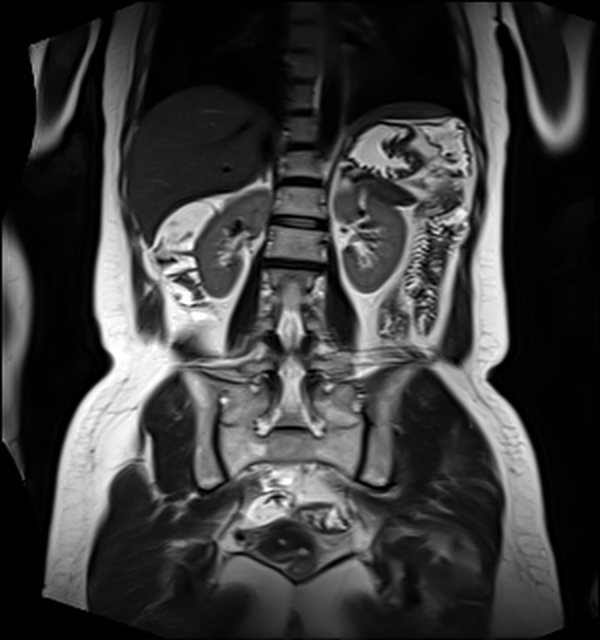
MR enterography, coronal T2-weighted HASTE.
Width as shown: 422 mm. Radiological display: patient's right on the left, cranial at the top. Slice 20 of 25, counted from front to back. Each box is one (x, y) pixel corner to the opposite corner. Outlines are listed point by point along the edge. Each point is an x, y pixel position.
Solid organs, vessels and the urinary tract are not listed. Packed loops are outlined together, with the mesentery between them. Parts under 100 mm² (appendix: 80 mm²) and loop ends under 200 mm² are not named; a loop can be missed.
The stomach is seen at box (344, 120) to (423, 179).
The jejunum/ileum appears in 2 parts: box (246, 470) to (293, 525); outline 446,184 455,184 461,190 463,203 456,203 445,213 432,213 425,223 430,228 451,228 469,222 469,231 439,280 441,293 437,300 439,313 435,331 427,337 418,337 414,308 404,295 402,272 410,259 412,240 424,221 416,215 416,208 424,200 433,200.
The ascending colon lies at outline 200,198 217,198 219,207 197,238 193,250 199,264 201,289 211,308 209,319 194,321 190,312 176,301 170,282 156,265 152,257 152,242 158,224 172,210.
The transverse colon lies at outline 448,118 457,120 457,123 440,131 430,143 422,131 422,126 428,122 441,122.
Descending colon, 3 separate parts: box (376, 284) to (409, 339); outline 456,204 465,204 469,208 469,217 463,225 430,227 426,223 432,214 445,214; box (432, 122) to (471, 175).
Sigmoid colon: box (294, 502) to (349, 533).
The rectum lies at box (286, 554) to (315, 579).